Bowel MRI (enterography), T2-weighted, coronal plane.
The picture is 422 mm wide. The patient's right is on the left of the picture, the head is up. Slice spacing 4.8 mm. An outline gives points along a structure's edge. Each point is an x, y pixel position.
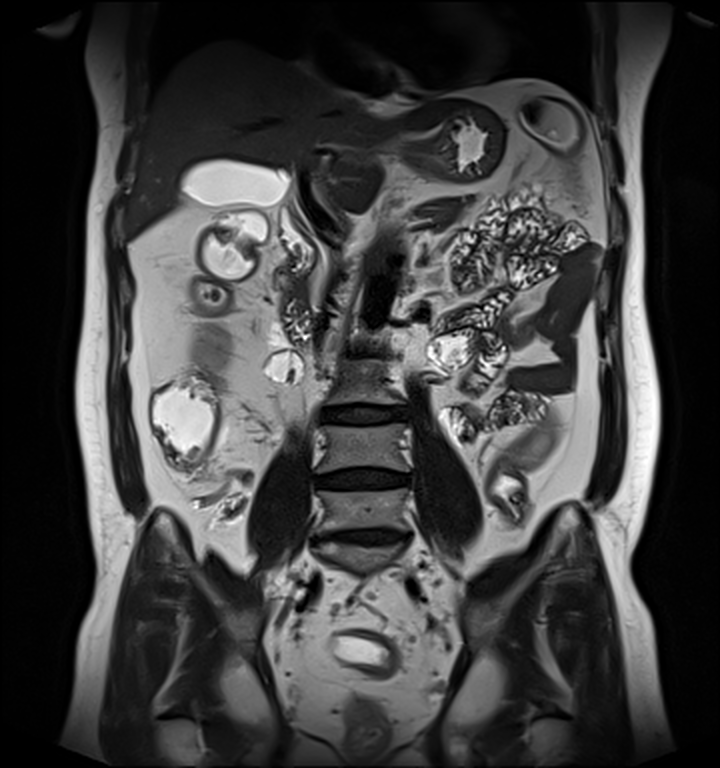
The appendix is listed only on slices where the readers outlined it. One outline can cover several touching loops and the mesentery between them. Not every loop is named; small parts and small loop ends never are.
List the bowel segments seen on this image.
The slice passes through the stomach to the left of the midline, the duodenum to the right of the midline, the small intestine on both sides of the midline, the appendix to the right of the midline, the cecum to the right of the midline, the ascending colon to the right of the midline, the transverse colon to the left of the midline, the descending colon to the left of the midline, the sigmoid colon and the rectum.
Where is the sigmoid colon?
Outline 348,628 365,628 389,638 379,644 373,659 362,665 359,671 340,665 328,645 334,632; outline 526,498 531,511 525,523 521,527 510,527 498,508.
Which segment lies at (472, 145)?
Stomach.
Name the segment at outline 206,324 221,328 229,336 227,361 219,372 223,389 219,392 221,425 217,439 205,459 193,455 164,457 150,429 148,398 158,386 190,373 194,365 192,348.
Ascending colon.
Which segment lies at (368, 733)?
Rectum.
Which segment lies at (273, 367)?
Small intestine.